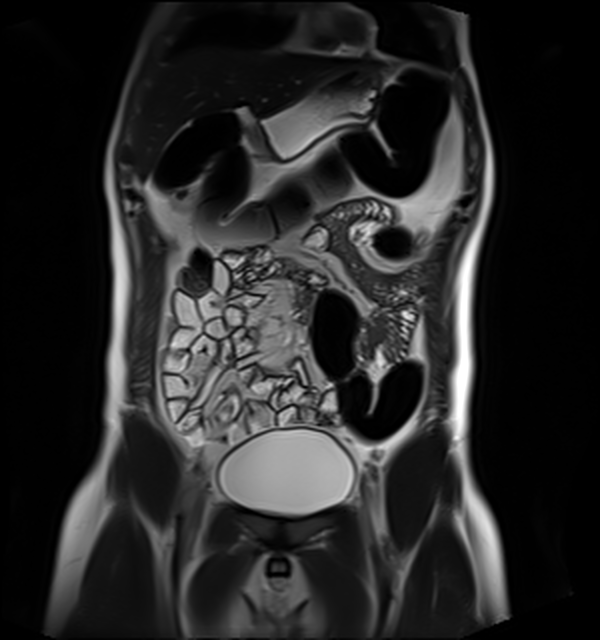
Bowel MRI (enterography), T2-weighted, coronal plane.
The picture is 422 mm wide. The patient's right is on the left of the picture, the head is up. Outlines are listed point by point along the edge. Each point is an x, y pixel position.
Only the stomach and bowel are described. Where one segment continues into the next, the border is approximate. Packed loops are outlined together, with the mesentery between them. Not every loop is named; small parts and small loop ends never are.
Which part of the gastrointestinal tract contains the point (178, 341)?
Small intestine.
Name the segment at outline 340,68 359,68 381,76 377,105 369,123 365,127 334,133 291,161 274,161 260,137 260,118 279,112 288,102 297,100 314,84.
Stomach.
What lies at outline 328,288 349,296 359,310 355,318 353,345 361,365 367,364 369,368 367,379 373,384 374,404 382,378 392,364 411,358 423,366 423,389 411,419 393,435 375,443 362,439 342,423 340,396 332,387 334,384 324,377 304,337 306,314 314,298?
Sigmoid colon.
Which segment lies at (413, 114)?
Transverse colon.
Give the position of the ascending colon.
Outline 196,118 201,141 211,161 203,174 197,201 187,211 182,211 160,195 160,190 154,185 154,172 172,138.
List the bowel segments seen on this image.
Seen on this image: the stomach, the small intestine on both sides, the ascending colon on the right side, the transverse colon on both sides and the sigmoid colon.